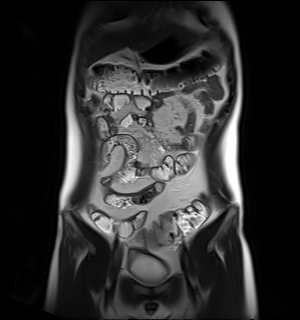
Bowel MRI (enterography), T2-weighted, coronal plane: 5 images, anterior to posterior.
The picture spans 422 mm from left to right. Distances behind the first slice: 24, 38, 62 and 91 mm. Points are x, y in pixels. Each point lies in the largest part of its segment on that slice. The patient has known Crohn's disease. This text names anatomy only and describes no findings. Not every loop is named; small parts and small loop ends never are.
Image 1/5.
Stomach (173, 45), small intestine (131, 175), transverse colon (105, 78), sigmoid colon (193, 217).
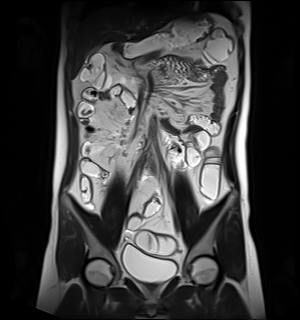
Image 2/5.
Stomach (183, 32), small intestine (177, 160), transverse colon (219, 46), descending colon (210, 175), sigmoid colon (163, 245).
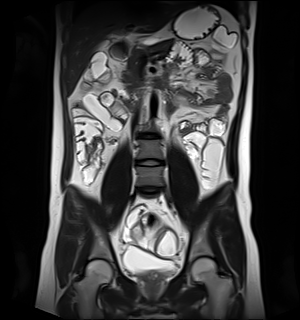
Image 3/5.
Stomach (197, 23), duodenum (164, 84), small intestine (195, 153), cecum (83, 147), ascending colon (86, 125), transverse colon (223, 40), descending colon (212, 153), sigmoid colon (164, 243).
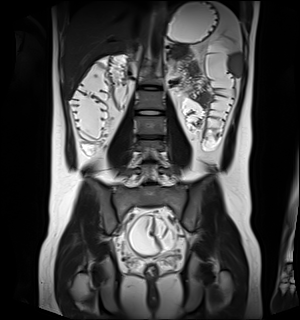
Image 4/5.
Stomach (191, 23), duodenum (116, 71), small intestine (189, 119), cecum (88, 148), ascending colon (88, 105), transverse colon (102, 62), descending colon (220, 79), sigmoid colon (167, 239), rectum (142, 240).
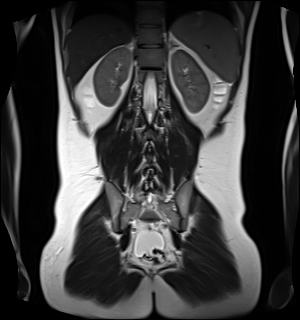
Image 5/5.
Ascending colon (89, 99), descending colon (220, 88), rectum (150, 244).
Course from stomach to rectum: stomach (images 1, 2, 3 and 4); duodenum (images 3 and 4); small intestine (images 1, 2, 3 and 4); cecum (images 3 and 4); ascending colon (images 3, 4 and 5); transverse colon (images 1, 2, 3 and 4); descending colon (images 2, 3, 4 and 5); sigmoid colon (images 1, 2, 3 and 4); rectum (images 4 and 5).